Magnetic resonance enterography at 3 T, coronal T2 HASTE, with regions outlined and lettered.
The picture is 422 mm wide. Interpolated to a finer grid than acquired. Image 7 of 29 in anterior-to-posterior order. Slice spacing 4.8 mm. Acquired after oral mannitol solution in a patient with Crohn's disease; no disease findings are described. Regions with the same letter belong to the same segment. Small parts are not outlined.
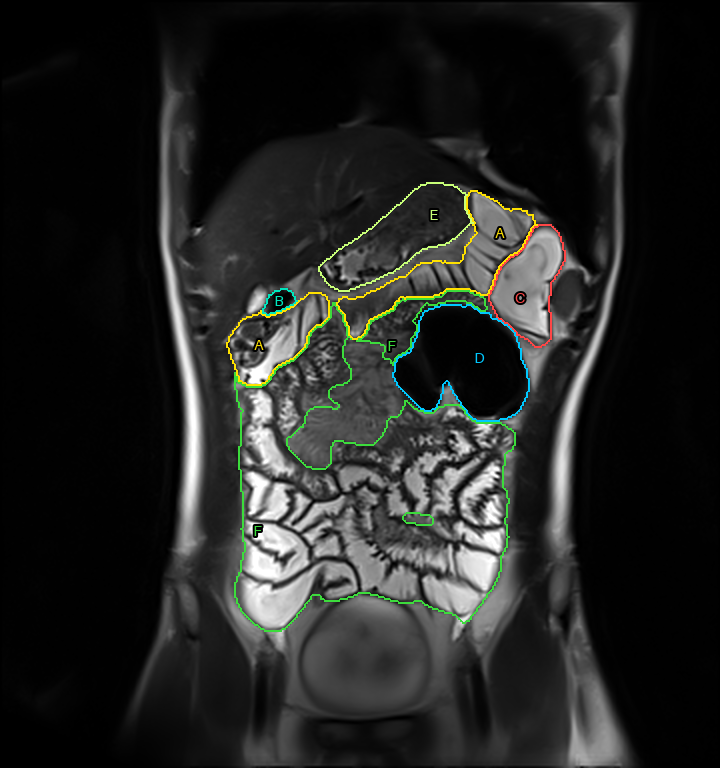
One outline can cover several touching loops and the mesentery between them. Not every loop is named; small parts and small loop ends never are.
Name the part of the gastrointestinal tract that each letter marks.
A: transverse colon
B: ascending colon
C: descending colon
D: sigmoid colon
E: stomach
F: small intestine (jejunum and ileum)